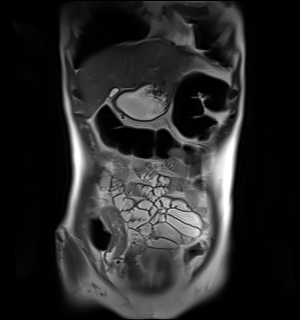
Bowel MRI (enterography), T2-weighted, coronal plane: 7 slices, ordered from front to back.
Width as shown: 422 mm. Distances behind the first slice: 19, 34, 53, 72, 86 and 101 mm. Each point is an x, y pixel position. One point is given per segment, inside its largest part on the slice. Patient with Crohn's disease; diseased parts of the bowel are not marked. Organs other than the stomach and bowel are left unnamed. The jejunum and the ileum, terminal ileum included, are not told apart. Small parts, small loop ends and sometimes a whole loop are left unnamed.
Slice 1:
Stomach (146, 103), small intestine (jejunum and ileum) (196, 221), cecum (99, 236), transverse colon (143, 143), sigmoid colon (190, 253).
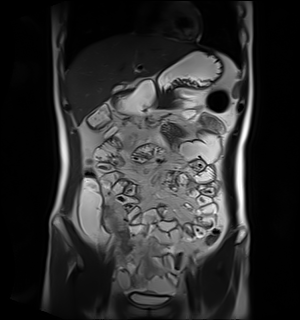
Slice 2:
Stomach (198, 69), small intestine (jejunum and ileum) (204, 178), cecum (90, 221), ascending colon (90, 195), transverse colon (208, 147), sigmoid colon (213, 237).
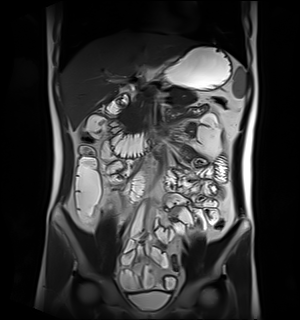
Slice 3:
Stomach (203, 69), duodenum (125, 145), small intestine (jejunum and ileum) (221, 168), cecum (85, 216), ascending colon (88, 186), transverse colon (209, 142), descending colon (222, 100), sigmoid colon (174, 263).
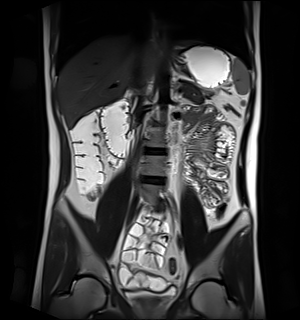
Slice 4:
Stomach (210, 67), duodenum (115, 120), small intestine (jejunum and ileum) (229, 140), appendix (90, 198), ascending colon (88, 167), transverse colon (89, 122), descending colon (220, 211), sigmoid colon (172, 265).
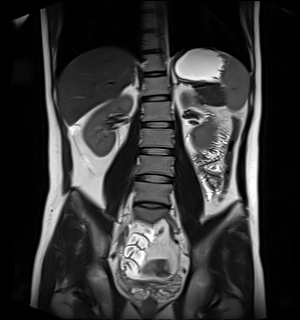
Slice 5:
Stomach (197, 65), small intestine (jejunum and ileum) (209, 194), descending colon (235, 122), sigmoid colon (160, 267), rectum (150, 310).
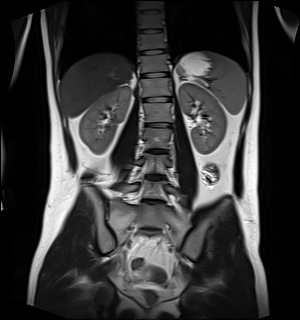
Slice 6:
Stomach (196, 64), small intestine (jejunum and ileum) (213, 179), sigmoid colon (151, 273), rectum (151, 297).
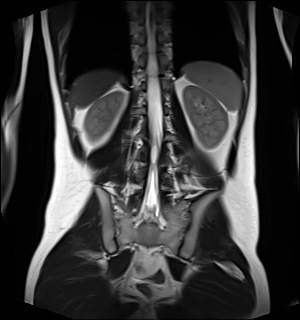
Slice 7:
Rectum (158, 278).
Summary: stomach on slices 1, 2, 3, 4, 5 and 6; duodenum on slices 3 and 4; small intestine (jejunum and ileum) on slices 1, 2, 3, 4, 5 and 6; appendix on slice 4; cecum on slices 1, 2 and 3; ascending colon on slices 2, 3 and 4; transverse colon on slices 1, 2, 3 and 4; descending colon on slices 3, 4 and 5; sigmoid colon on slices 1, 2, 3, 4, 5 and 6; rectum on slices 5, 6 and 7.